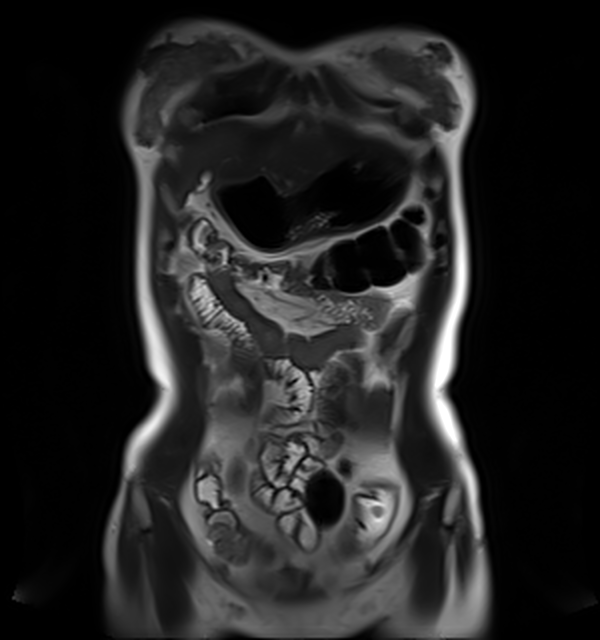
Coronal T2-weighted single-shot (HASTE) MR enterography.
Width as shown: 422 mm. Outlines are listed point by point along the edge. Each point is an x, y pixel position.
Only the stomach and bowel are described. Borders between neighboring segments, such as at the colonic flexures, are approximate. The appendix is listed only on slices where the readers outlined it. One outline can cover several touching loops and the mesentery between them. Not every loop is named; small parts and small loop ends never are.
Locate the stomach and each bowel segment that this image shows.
The stomach is seen at outline 372,142 393,142 403,150 413,166 413,185 385,219 357,231 312,235 281,251 266,253 250,247 206,195 206,188 212,182 239,178 262,168 273,172 286,188 293,188 315,178 344,152.
Jejunum/ileum, 3 separate parts: outline 212,270 221,270 231,276 255,309 277,322 288,336 299,336 308,342 308,336 321,336 340,324 322,309 315,295 288,295 288,288 313,286 332,296 383,294 391,300 391,309 377,329 357,328 367,336 369,343 364,345 362,341 357,347 344,345 331,358 339,362 342,354 349,352 359,364 357,391 361,396 361,421 353,429 335,430 341,434 337,453 325,462 327,467 318,471 303,488 305,509 321,534 319,545 309,553 302,551 289,537 284,537 276,529 276,516 256,505 250,497 250,482 258,471 258,456 248,455 246,444 254,436 266,437 270,431 266,414 272,406 288,405 284,386 275,379 263,384 261,413 257,417 242,417 233,409 222,407 216,399 216,392 222,388 231,388 240,396 244,394 240,391 242,374 230,359 232,352 226,345 226,338 202,327 188,299 190,276 199,272 207,278, minus the area inside outline 316,400 317,400 317,417 315,419 308,419 308,416 314,411 314,408 316,407; outline 226,500 237,514 241,525 257,536 265,546 263,553 254,553 245,563 239,565 222,557 214,549 208,539 208,526 204,521 204,514 217,512; outline 232,462 241,464 243,468 241,487 235,493 228,491 226,487 226,468.
The cecum lies at outline 206,456 217,458 219,471 223,476 219,486 219,501 213,507 202,505 194,497 194,472 198,462.
The transverse colon lies at outline 410,204 419,204 425,210 425,223 419,228 423,240 421,267 391,287 372,285 359,293 340,295 313,285 268,291 251,281 234,281 229,273 214,269 196,255 186,241 190,224 203,216 215,226 220,238 233,244 240,254 254,262 299,260 309,266 334,242 353,238 374,226 387,226.
The descending colon lies at outline 378,476 391,478 401,486 399,511 389,531 356,519 350,507 350,498 358,484.
The sigmoid colon appears in 2 parts: outline 324,468 329,468 347,484 343,515 337,527 325,533 316,525 304,499 306,486; outline 354,518 373,524 387,533 371,549 352,553 351,557 344,559 338,553 338,540 348,522.